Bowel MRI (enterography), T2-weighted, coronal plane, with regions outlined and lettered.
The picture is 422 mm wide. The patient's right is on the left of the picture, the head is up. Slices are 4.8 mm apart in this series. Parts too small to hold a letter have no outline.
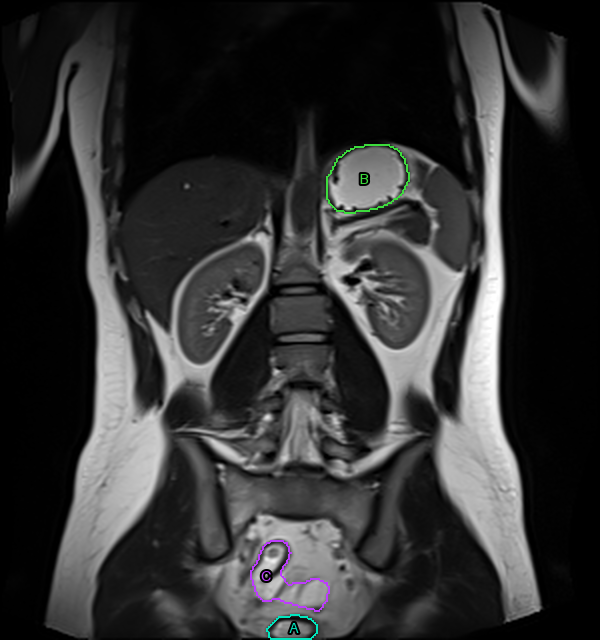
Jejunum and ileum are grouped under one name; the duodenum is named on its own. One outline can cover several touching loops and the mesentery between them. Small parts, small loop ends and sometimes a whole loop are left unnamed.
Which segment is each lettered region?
A: rectum
B: stomach
C: sigmoid colon